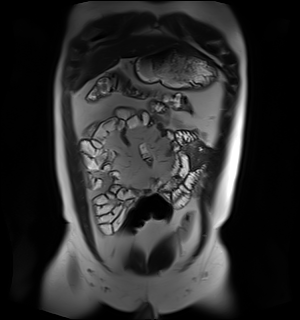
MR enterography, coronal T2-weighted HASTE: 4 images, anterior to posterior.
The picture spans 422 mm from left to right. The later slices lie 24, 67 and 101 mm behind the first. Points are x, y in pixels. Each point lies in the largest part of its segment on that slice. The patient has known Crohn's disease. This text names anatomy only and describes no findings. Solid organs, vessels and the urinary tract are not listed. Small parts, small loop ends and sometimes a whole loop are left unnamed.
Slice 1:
Stomach (174, 70), small intestine (90, 167), transverse colon (115, 80), sigmoid colon (160, 209).
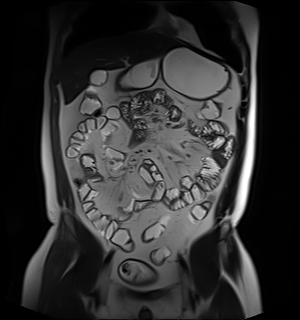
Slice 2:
Stomach (193, 73), small intestine (219, 141), transverse colon (90, 105), sigmoid colon (153, 231).
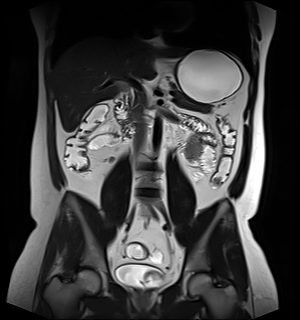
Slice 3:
Stomach (206, 75), duodenum (122, 103), small intestine (206, 167), ascending colon (75, 151), transverse colon (102, 109), descending colon (225, 163), sigmoid colon (138, 251).
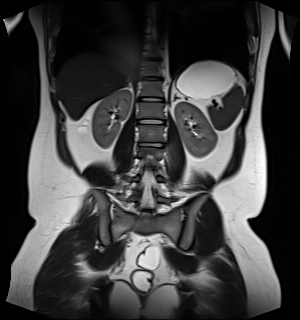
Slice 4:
Stomach (203, 79), ascending colon (83, 128), sigmoid colon (151, 248), rectum (141, 280).
Course from stomach to rectum: stomach (slices 1, 2, 3 and 4); duodenum (slice 3); small intestine (slices 1, 2 and 3); ascending colon (slices 3 and 4); transverse colon (slices 1, 2 and 3); descending colon (slice 3); sigmoid colon (slices 1, 2, 3 and 4); rectum (slice 4).